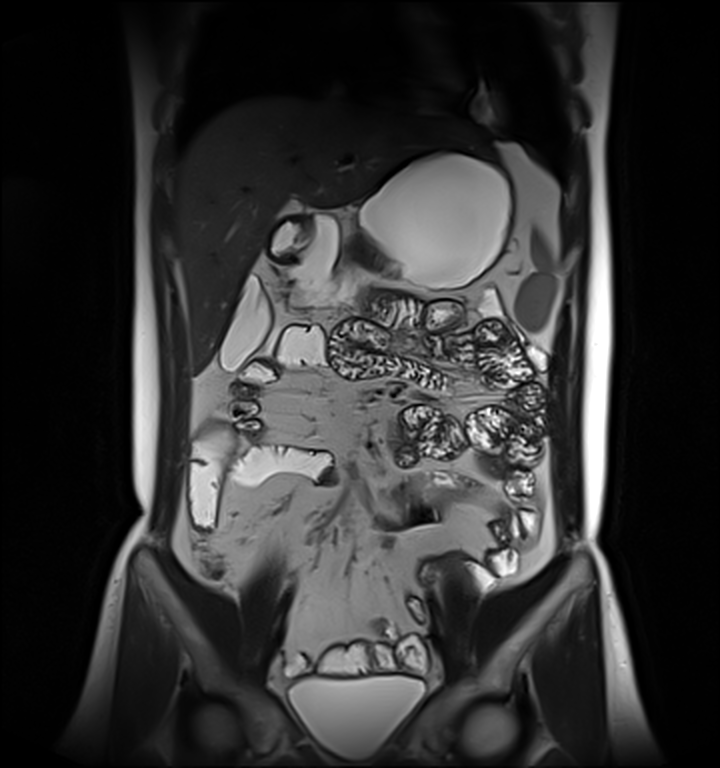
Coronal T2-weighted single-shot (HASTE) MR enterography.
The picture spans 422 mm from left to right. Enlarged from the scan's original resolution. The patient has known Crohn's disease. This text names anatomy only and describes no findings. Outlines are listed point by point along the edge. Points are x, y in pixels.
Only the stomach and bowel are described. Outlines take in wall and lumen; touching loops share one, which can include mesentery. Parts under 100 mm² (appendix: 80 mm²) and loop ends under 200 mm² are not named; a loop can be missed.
Seen on this image: the stomach on both sides, the duodenum on the right side, the small bowel on both sides, the cecum on the right side, the ascending colon on the right side, the transverse colon, the descending colon on the left side and the sigmoid colon.
Stomach, 2 separate parts: outline 316,212 333,214 341,228 337,271 355,284 353,303 347,307 304,309 286,303 290,288 284,266 306,247 312,231 312,220 306,214; outline 442,148 497,158 507,168 515,184 515,225 501,259 477,281 463,289 428,291 404,279 400,270 368,241 356,227 356,212 410,158.
The duodenum is seen at outline 292,214 305,214 311,220 311,231 295,259 287,265 276,265 266,253 268,230 280,218.
The small bowel appears in 5 parts: outline 256,358 273,360 289,368 275,383 261,388 259,403 261,419 265,422 263,441 302,448 327,448 335,456 339,474 337,485 318,487 297,473 276,473 257,487 242,487 230,479 230,468 246,449 246,442 238,435 228,413 228,386 242,366; outline 380,616 395,624 402,638 419,636 425,642 431,654 431,671 427,675 410,677 401,669 399,673 366,673 363,677 304,673 296,679 280,675 280,664 300,650 310,658 319,658 340,640 348,644 356,638 365,638 370,644 389,642 385,635 372,629 372,622; outline 374,288 407,292 422,300 463,300 472,322 493,316 523,346 525,357 536,372 543,374 549,390 547,439 543,457 535,468 535,485 529,491 510,499 499,481 480,471 471,447 449,461 422,457 409,469 394,463 396,416 404,406 429,402 461,420 470,410 495,404 502,396 484,387 477,371 428,357 408,347 399,337 391,344 394,352 443,370 451,383 428,389 395,377 346,381 326,367 326,332 342,318 359,314 362,296; outline 408,592 415,594 425,604 427,608 427,623 425,625 420,625 418,620 408,611 406,607 406,594; outline 496,518 507,522 511,545 519,548 519,569 515,573 500,577 491,589 480,591 472,581 471,571 462,571 446,563 435,569 429,568 427,575 433,578 429,585 418,585 422,558 465,550 483,564 486,550 503,548 496,543 496,536 488,527.
The cecum is seen at outline 190,522 198,532 211,532 205,536 203,545 205,555 223,566 223,575 219,579 206,579 200,573 200,554 192,545 194,528.
The ascending colon lies in 2 separate regions: outline 210,416 233,422 239,449 221,490 217,527 213,531 198,531 190,521 186,505 186,448 196,426; outline 248,274 261,278 265,293 275,306 275,321 261,347 235,373 224,373 218,367 220,334.
The transverse colon lies at outline 286,324 323,326 327,354 325,367 290,369 270,357 272,344.
The descending colon appears in 2 parts: outline 496,288 503,298 503,307 507,315 521,326 521,331 530,342 537,342 547,350 551,358 549,371 536,371 534,364 524,353 524,346 496,319 492,295; outline 532,488 543,496 541,533 532,533 524,525 512,501.
The sigmoid colon is seen at outline 432,470 453,470 481,480 499,492 517,512 523,525 532,534 539,534 537,543 520,553 520,548 512,545 508,520 503,515 490,519 496,514 465,501 448,501 443,508 443,519 435,523 418,525 403,533 380,529 374,521 376,516 392,524 404,523 404,510 394,497 396,486 412,472.